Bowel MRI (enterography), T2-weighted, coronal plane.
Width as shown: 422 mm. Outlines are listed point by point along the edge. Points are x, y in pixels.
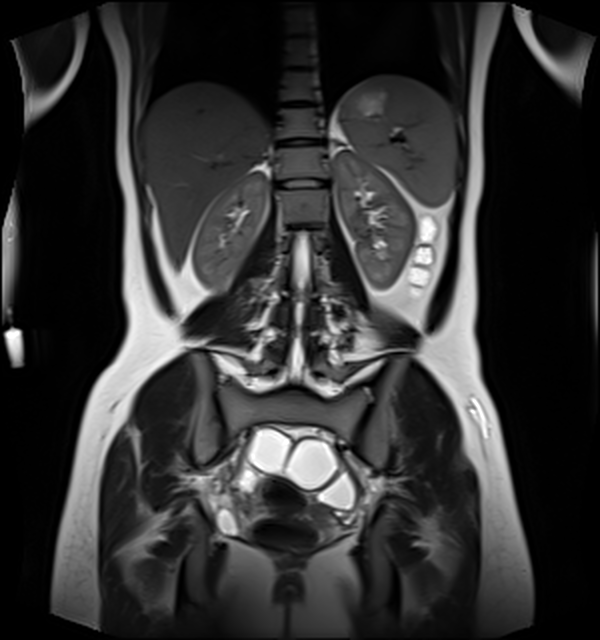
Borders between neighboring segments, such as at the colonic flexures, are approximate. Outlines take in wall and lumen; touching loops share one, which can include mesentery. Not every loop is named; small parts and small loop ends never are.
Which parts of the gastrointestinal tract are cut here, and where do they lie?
The stomach lies at outline 366,92 383,92 385,94 381,113 364,115 358,109 358,98.
Descending colon: outline 422,216 431,216 439,228 433,242 435,261 431,266 429,283 419,295 410,295 408,270 418,243 418,220.
The sigmoid colon is seen at outline 266,426 277,428 294,440 315,436 329,442 339,460 339,469 353,474 357,480 355,507 351,511 332,511 320,505 313,493 302,491 281,477 261,473 257,474 257,487 253,491 242,489 240,478 246,470 252,469 248,461 250,440 256,430.
The rectum is seen at outline 270,480 281,482 305,496 305,505 293,519 317,532 319,539 313,547 299,553 276,551 262,545 252,535 252,526 256,522 272,517 264,499 264,488.